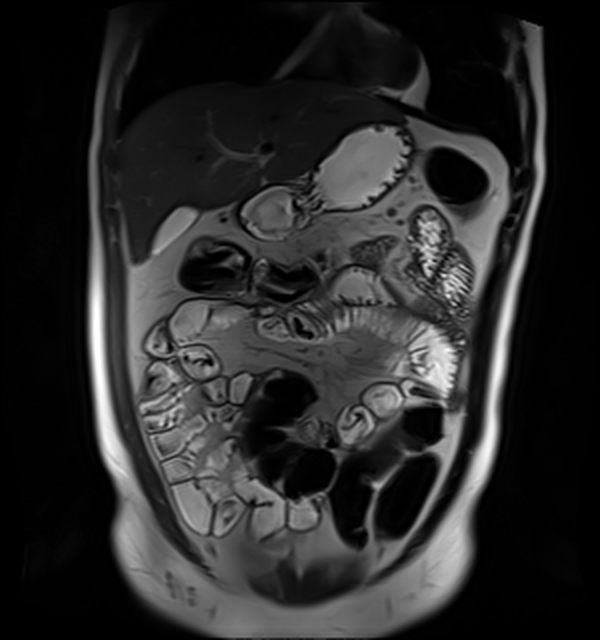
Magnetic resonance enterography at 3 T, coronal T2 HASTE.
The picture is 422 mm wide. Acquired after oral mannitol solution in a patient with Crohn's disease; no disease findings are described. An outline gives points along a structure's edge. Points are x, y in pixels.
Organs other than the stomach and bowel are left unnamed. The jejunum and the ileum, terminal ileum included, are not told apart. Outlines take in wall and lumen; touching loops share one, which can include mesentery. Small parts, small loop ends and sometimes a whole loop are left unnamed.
This slice shows the stomach on both sides of the midline, the small bowel on both sides of the midline, the transverse colon on both sides of the midline and the sigmoid colon on both sides of the midline.
Stomach and bowel:
- Stomach: outline 368,122 401,124 411,132 415,142 411,167 375,205 361,211 322,213 314,217 305,229 292,231 279,241 254,239 238,225 234,210 242,200 270,184 305,184 318,160 342,134
- Small bowel: outline 420,208 433,208 437,212 451,239 469,254 475,270 469,298 473,310 467,326 469,341 459,370 455,405 442,409 431,403 414,403 405,411 400,413 398,409 387,419 382,419 361,441 354,441 347,447 320,445 302,433 300,424 306,419 304,416 333,424 342,408 358,403 366,386 374,382 395,382 392,368 406,355 406,338 399,333 380,335 367,327 352,327 345,333 323,339 290,337 274,341 256,333 251,317 242,317 229,327 210,323 203,328 197,341 207,344 217,354 223,373 231,376 247,370 257,374 245,390 243,409 235,426 235,445 245,473 268,486 281,486 283,495 290,500 301,500 306,496 317,498 319,525 305,533 290,533 287,541 291,551 287,555 276,555 256,543 246,531 245,515 225,537 198,535 188,529 174,505 170,488 136,411 144,368 148,365 140,344 148,328 156,320 171,314 182,300 188,298 215,298 244,304 253,304 262,298 289,302 316,274 349,262 350,248 354,244 384,234 395,236 397,245 379,264 379,275 409,304 416,294 398,277 398,272 412,257 406,236 412,216, minus the area inside outline 196,386 205,400 205,405 199,411 190,411 186,405 186,396 and outline 212,424 217,424 225,435 217,445 208,447 206,430
- Transverse colon: outline 200,236 233,242 245,248 252,258 263,256 288,268 302,264 309,266 310,258 318,248 327,244 331,248 331,261 289,301 276,301 261,295 250,297 247,293 194,293 180,283 178,272 190,244; outline 436,146 449,146 463,152 487,174 487,191 475,205 446,207 428,189 422,168 428,152
- Sigmoid colon: outline 270,366 283,366 309,378 317,390 317,399 305,412 301,423 283,430 287,437 311,442 320,450 333,454 338,462 354,448 365,450 392,418 406,410 426,406 443,410 445,429 441,437 425,449 421,445 415,449 404,447 401,452 400,464 420,452 435,452 441,460 433,489 405,537 397,541 374,539 372,512 378,492 390,481 389,475 371,490 363,526 369,534 369,541 361,549 352,549 340,541 334,529 327,489 294,499 284,493 281,485 272,485 246,473 238,441 238,424 246,407 244,396 254,380